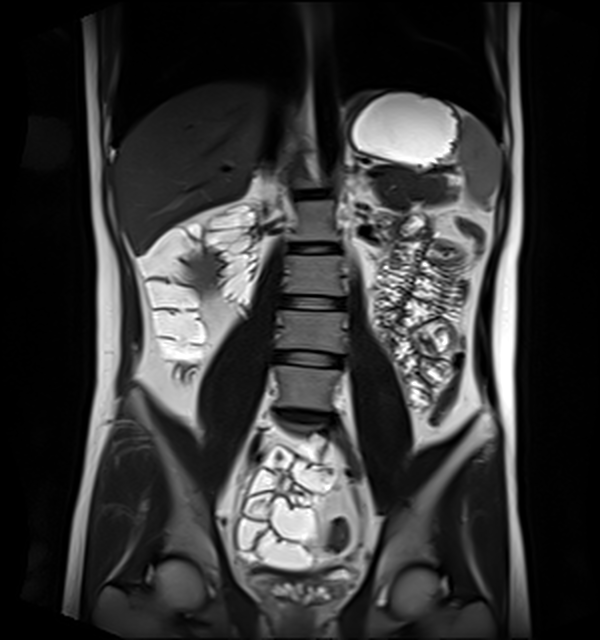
Coronal T2-weighted single-shot (HASTE) MR enterography.
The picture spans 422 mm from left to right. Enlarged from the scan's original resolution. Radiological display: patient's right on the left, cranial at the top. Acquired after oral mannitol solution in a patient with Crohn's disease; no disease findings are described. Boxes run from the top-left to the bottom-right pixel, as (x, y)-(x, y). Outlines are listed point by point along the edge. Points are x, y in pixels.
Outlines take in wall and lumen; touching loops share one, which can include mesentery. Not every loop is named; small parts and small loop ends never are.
This slice shows the stomach to the left of the midline, the duodenum to the right of the midline, the small intestine on both sides of the midline, the appendix to the right of the midline, the ascending colon to the right of the midline, the transverse colon to the right of the midline, the descending colon to the left of the midline, the sigmoid colon and the rectum.
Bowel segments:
- Stomach: box (348, 88)-(459, 169)
- Duodenum: box (202, 200)-(261, 319)
- Small intestine: box (234, 434)-(339, 569); outline (354, 200) (369, 202) (402, 218) (421, 212) (427, 216) (429, 227) (436, 234) (455, 238) (467, 252) (467, 267) (453, 280) (459, 317) (455, 326) (449, 381) (427, 413) (414, 413) (410, 409) (406, 380) (394, 369) (392, 352) (382, 332) (374, 327) (370, 294) (386, 248) (372, 249) (354, 233) (352, 228) (356, 218) (350, 207)
- Appendix: box (172, 362)-(199, 385)
- Ascending colon: box (136, 252)-(209, 361)
- Transverse colon: outline (194, 220) (207, 220) (201, 228) (201, 249) (205, 253) (198, 251) (189, 256) (189, 261) (187, 255) (173, 251) (154, 251) (144, 255) (146, 248) (166, 228) (172, 224)
- Descending colon: outline (462, 334) (467, 336) (469, 342) (465, 348) (463, 383) (459, 386) (455, 403) (441, 423) (437, 427) (430, 427) (426, 416) (438, 394) (450, 381) (452, 358) (460, 349); outline (454, 214) (463, 214) (470, 220) (475, 220) (485, 230) (485, 251) (483, 257) (475, 263) (472, 247) (474, 240) (458, 233) (452, 219); box (454, 276)-(471, 307)
- Sigmoid colon: box (322, 516)-(351, 555)
- Rectum: box (282, 608)-(315, 639)